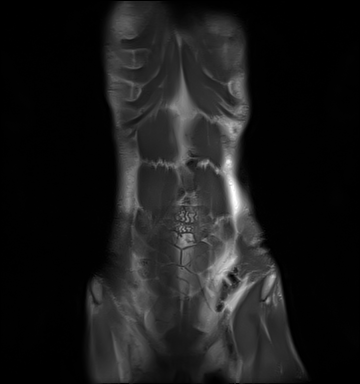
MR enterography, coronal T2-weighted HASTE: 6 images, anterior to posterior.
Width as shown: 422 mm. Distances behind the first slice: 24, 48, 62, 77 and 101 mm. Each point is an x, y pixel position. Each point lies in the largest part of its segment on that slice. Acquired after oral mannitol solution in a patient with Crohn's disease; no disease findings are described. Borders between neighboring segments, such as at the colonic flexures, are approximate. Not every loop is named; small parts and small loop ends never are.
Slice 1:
Small intestine (jejunum and ileum) (183, 240), sigmoid colon (226, 288).
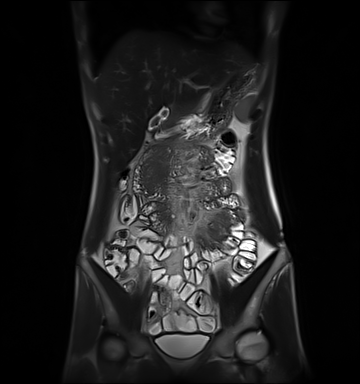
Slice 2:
Stomach (198, 126), duodenum (161, 113), small intestine (jejunum and ileum) (239, 235), cecum (115, 260), ascending colon (119, 239), transverse colon (128, 210), descending colon (245, 261), sigmoid colon (201, 302).
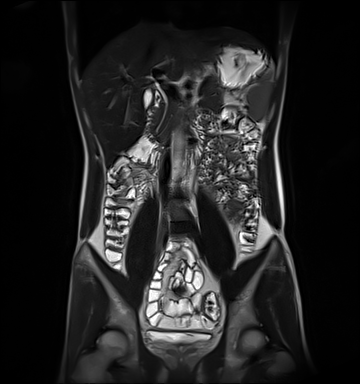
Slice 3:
Stomach (238, 65), duodenum (147, 151), small intestine (jejunum and ileum) (244, 187), cecum (115, 257), ascending colon (116, 214), transverse colon (229, 116), descending colon (247, 237), sigmoid colon (208, 304).
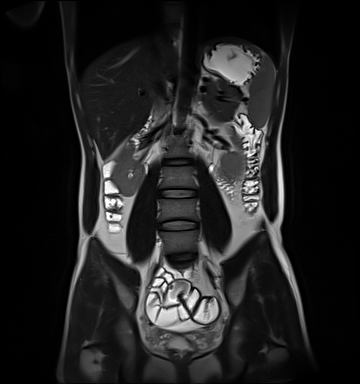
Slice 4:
Stomach (236, 62), duodenum (135, 139), small intestine (jejunum and ileum) (158, 281), ascending colon (113, 201), transverse colon (239, 117), descending colon (251, 137), sigmoid colon (206, 310), rectum (180, 346).
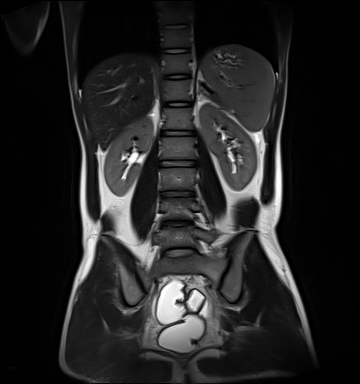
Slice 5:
Stomach (229, 55), sigmoid colon (195, 301), rectum (182, 330).
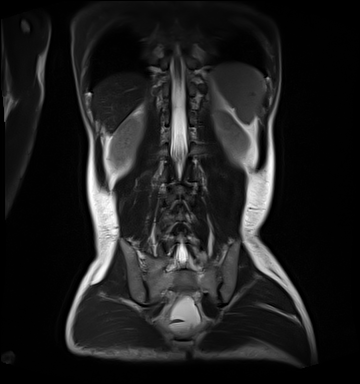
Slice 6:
Rectum (184, 317).
In order along the tract: stomach on slices 2, 3, 4 and 5; duodenum on slices 2, 3 and 4; small intestine (jejunum and ileum) on slices 1, 2, 3 and 4; cecum on slices 2 and 3; ascending colon on slices 2, 3 and 4; transverse colon on slices 2, 3 and 4; descending colon on slices 2, 3 and 4; sigmoid colon on slices 1, 2, 3, 4 and 5; rectum on slices 4, 5 and 6.